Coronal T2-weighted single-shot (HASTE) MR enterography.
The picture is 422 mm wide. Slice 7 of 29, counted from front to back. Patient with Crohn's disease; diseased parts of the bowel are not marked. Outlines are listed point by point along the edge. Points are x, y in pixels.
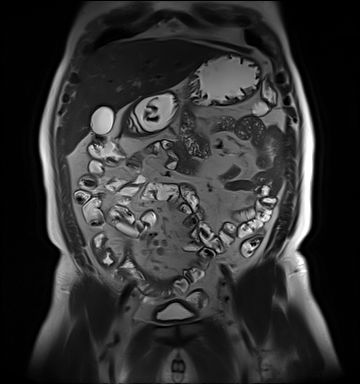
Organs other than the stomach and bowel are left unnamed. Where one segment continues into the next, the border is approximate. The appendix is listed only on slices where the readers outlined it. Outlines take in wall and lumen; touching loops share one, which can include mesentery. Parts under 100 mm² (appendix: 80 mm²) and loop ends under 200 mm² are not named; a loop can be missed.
This slice shows the stomach on both sides of the midline, the small intestine (jejunum and ileum) on both sides of the midline, the transverse colon on both sides of the midline and the sigmoid colon.
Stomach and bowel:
- Stomach: outline 168,91 176,93 179,100 178,112 171,124 156,133 142,137 133,137 120,133 118,129 119,122 129,105 140,96 146,97; outline 224,51 233,51 258,60 261,78 257,90 244,101 229,107 192,104 186,94 186,87 191,72 201,62
- Small intestine (jejunum and ileum): outline 225,115 231,116 234,120 242,116 256,116 261,119 262,124 266,127 269,124 276,125 286,137 285,172 278,185 279,187 281,185 281,186 275,198 275,216 273,216 266,224 263,224 256,232 244,238 234,235 232,243 229,246 225,246 224,249 217,253 215,258 209,262 204,276 197,279 185,292 166,295 165,299 158,296 144,296 135,290 127,276 121,280 117,270 109,272 100,267 90,249 92,234 98,230 103,231 107,237 107,243 116,258 121,257 124,253 124,241 131,241 134,246 134,259 148,273 158,279 168,279 178,275 181,269 189,269 192,262 197,259 195,251 188,252 182,249 182,247 191,241 187,235 196,224 183,224 182,221 188,215 180,210 177,205 169,206 161,201 141,198 144,183 128,204 136,217 140,216 144,211 151,210 156,216 154,224 136,237 113,228 107,222 101,228 95,228 84,220 81,205 74,196 76,179 86,171 88,160 97,160 105,168 104,173 95,178 98,185 106,182 112,175 130,180 136,174 142,174 145,177 145,184 147,182 163,184 171,181 186,183 196,190 199,205 204,212 204,218 217,230 224,222 232,222 235,219 235,212 242,208 253,206 257,195 254,191 250,190 241,192 226,191 223,188 223,181 219,176 220,172 227,169 233,163 237,163 241,171 238,176 231,178 233,181 237,179 250,180 258,172 266,169 265,167 259,167 255,163 257,152 251,142 240,141 228,132 211,133 210,128 216,119, minus the area inside outline 110,192 118,194 120,199 116,203 109,205 105,209 105,212 101,207 102,196 105,196; outline 187,107 194,113 196,131 206,137 210,147 209,154 206,157 196,158 198,161 197,166 193,172 185,174 175,169 163,167 168,155 168,151 164,147 162,147 158,153 146,155 142,159 140,169 124,164 134,151 141,151 146,145 160,138 164,137 173,140 178,138 181,133 180,123 182,115
- Transverse colon: outline 92,133 100,133 114,139 124,152 125,157 122,161 114,167 109,166 107,168 99,160 88,156 86,147 92,139; outline 267,73 275,88 277,103 276,107 271,109 268,114 259,117 253,115 251,111 254,103 261,96 261,84
- Sigmoid colon: outline 197,287 203,289 207,294 208,300 204,307 198,307 186,301 186,295 192,289; outline 261,228 265,230 265,236 256,249 254,255 247,260 242,256 239,250 239,245 245,239 254,236